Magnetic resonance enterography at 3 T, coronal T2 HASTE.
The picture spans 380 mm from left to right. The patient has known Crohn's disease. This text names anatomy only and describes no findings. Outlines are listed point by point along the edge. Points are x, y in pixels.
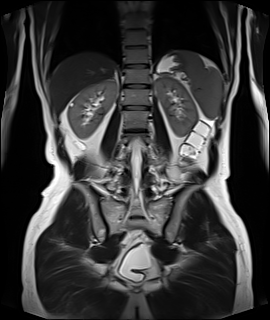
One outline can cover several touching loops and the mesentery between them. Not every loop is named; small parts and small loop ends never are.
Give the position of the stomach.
Outline 166,54 176,54 180,65 173,73 158,74 155,72 155,66 161,57.
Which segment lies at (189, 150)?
Descending colon.
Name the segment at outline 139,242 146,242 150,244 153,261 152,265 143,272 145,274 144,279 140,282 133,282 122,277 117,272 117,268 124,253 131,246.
Rectum.
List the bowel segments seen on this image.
The slice passes through the stomach on the left side, the descending colon on the left side and the rectum.